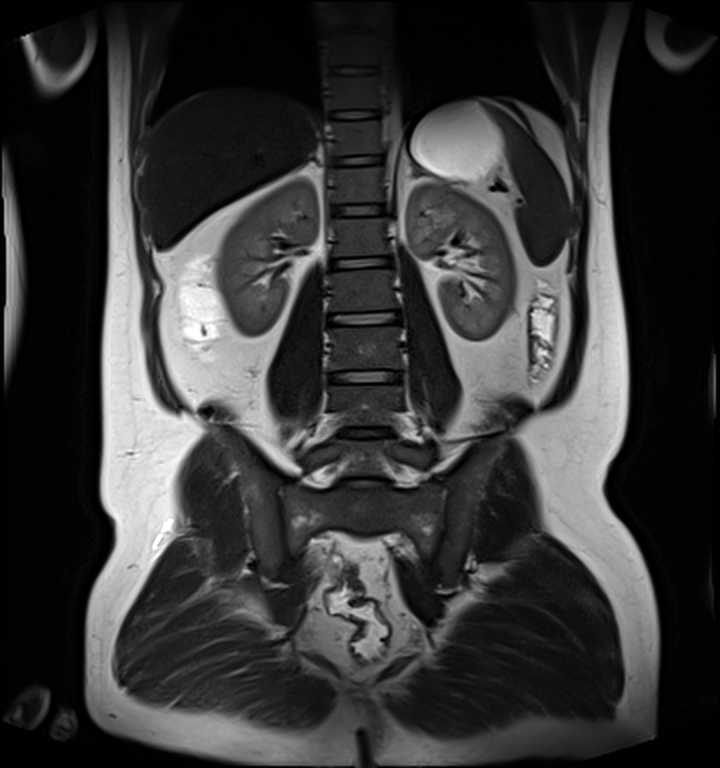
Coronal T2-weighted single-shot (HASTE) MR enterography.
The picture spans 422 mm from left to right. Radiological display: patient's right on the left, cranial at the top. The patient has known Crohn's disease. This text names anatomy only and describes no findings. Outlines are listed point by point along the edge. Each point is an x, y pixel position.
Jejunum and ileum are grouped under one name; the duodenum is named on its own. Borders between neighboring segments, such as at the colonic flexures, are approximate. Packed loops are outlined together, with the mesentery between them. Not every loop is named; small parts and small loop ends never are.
Seen on this image: the stomach on the patient's left, the ascending colon on the patient's right, the descending colon on the patient's left, the sigmoid colon and the rectum.
The stomach lies at outline 462,98 483,102 505,134 505,165 479,181 436,177 414,165 406,151 408,132 426,112.
The ascending colon is seen at outline 194,258 211,262 213,279 225,308 219,335 209,344 211,357 207,361 200,361 190,349 182,333 178,303 180,278 186,264.
The descending colon lies at outline 540,280 551,284 555,292 559,323 551,367 539,383 530,383 526,373 526,312.
Sigmoid colon: outline 330,554 339,554 357,566 357,577 367,586 363,601 339,605 328,605 324,601 324,590 338,579 328,561.
Rectum: outline 366,596 379,602 383,615 391,624 391,639 387,655 381,661 360,665 348,651 348,640 356,626 326,613 324,604 339,606 363,602.